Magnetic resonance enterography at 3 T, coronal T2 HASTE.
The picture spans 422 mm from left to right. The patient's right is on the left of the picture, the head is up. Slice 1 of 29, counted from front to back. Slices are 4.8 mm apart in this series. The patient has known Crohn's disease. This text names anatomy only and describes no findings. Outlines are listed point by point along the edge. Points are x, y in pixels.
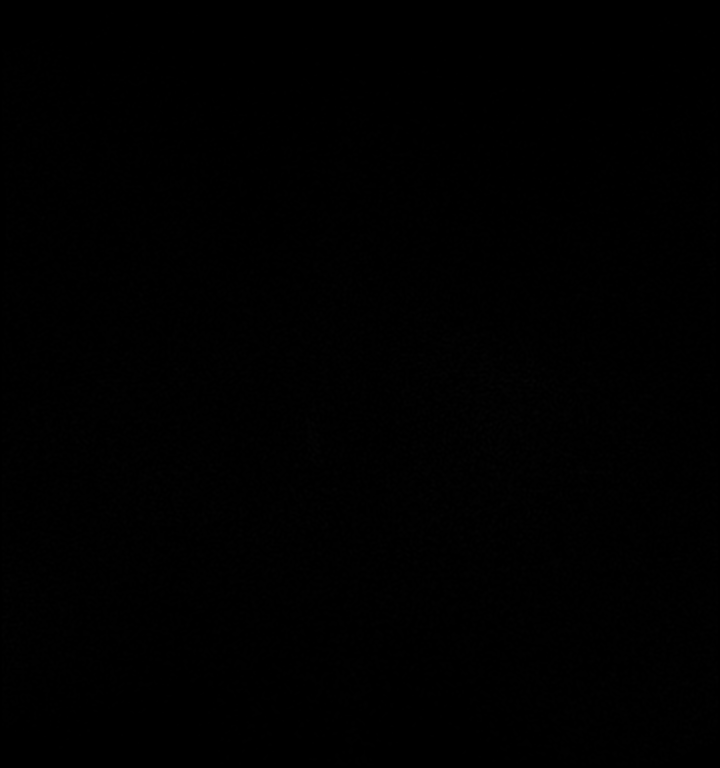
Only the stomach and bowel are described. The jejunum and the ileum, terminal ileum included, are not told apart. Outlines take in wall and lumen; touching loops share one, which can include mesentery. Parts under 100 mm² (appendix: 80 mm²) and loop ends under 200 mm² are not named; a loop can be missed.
This image shows no part of the stomach, small intestine, colon or rectum.